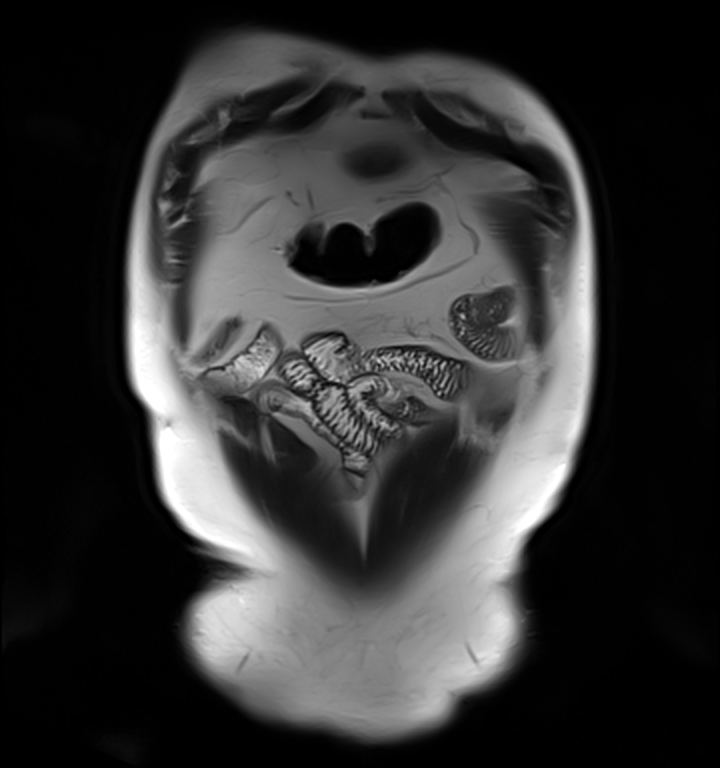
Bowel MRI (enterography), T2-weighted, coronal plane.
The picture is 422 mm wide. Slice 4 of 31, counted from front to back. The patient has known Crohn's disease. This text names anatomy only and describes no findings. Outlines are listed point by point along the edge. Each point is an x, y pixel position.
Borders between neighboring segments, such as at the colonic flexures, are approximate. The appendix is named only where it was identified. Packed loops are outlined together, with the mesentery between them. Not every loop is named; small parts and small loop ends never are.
Stomach: outline 372,140 401,146 417,160 417,165 401,177 379,181 352,179 342,173 340,154 358,142.
Small intestine, 3 separate parts: outline 232,318 239,320 239,331 211,359 198,359 206,351 208,338; outline 266,324 277,332 286,352 295,352 314,330 337,330 366,350 374,346 429,346 446,358 465,362 473,372 473,381 463,393 438,401 415,377 392,373 387,381 399,390 397,403 417,398 431,417 421,423 402,419 401,437 377,459 367,458 365,479 359,489 354,489 346,485 342,458 312,431 305,419 296,419 279,409 258,411 257,385 235,395 208,395 200,385 204,366 225,364, minus the area inside outline 272,368 273,368 273,373 281,381 274,381 273,379 264,379 266,377 266,374; outline 498,284 511,286 519,296 513,317 501,326 519,328 529,336 531,347 519,359 490,359 464,349 448,321 448,308 456,298.
The transverse colon occupies outline 404,202 425,202 443,220 443,239 435,257 411,277 383,287 316,287 286,265 284,244 310,220 319,220 326,230 338,222 365,226 377,222 386,208.